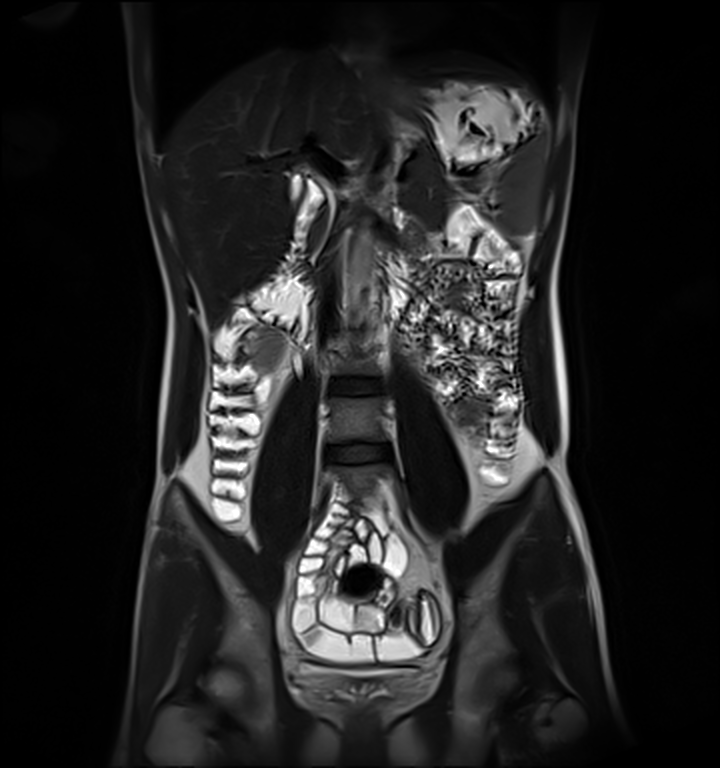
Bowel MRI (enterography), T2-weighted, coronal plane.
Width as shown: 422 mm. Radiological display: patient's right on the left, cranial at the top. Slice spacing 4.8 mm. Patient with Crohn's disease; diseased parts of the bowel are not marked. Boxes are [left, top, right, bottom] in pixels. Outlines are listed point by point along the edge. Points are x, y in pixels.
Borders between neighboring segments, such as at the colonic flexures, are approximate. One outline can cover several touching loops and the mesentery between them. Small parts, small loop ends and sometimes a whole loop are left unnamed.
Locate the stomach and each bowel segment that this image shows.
The stomach occupies box [418, 76, 541, 175].
Duodenum, 2 separate parts: outline 294,172 311,176 327,196 327,211 309,230 313,244 311,279 315,284 309,349 302,349 289,335 256,321 246,307 246,294 274,271 286,249 296,206 286,199 284,182; box [376, 242, 409, 321].
The small intestine appears in 2 parts: outline 336,482 349,496 354,512 372,504 385,506 391,527 409,550 409,565 401,577 392,577 369,561 354,563 337,578 337,593 350,602 379,606 387,616 390,634 405,634 412,642 423,644 425,651 419,657 401,661 332,661 308,653 292,635 290,606 296,564 306,540 326,511, minus the area inside outline 338,534 343,536 345,543 333,558 330,577 330,574 326,571 326,562 328,561 328,554 332,549 332,540; outline 418,230 438,256 465,258 481,268 489,291 501,302 503,313 513,316 517,328 515,373 519,391 509,385 499,388 483,441 472,439 452,421 428,387 418,358 402,347 392,323 410,301 410,254 406,248.
The cecum occupies box [212, 500, 243, 523].
The ascending colon is seen at box [206, 306, 261, 501].
The transverse colon lies at box [444, 202, 501, 257].
The descending colon lies in 2 separate regions: outline 502,236 519,248 523,258 523,273 517,282 513,307 494,291 498,280 486,275 470,259 476,246 485,242 495,248; outline 504,386 513,388 519,400 515,428 517,441 515,455 509,462 509,483 492,487 482,481 478,466 486,459 482,446 490,433 492,408.
Sigmoid colon: outline 384,572 397,582 400,598 415,594 418,588 425,588 439,600 443,631 429,651 423,643 394,629 388,612 372,603.
Rectum: outline 358,564 373,564 383,570 371,601 346,599 338,591 344,572.